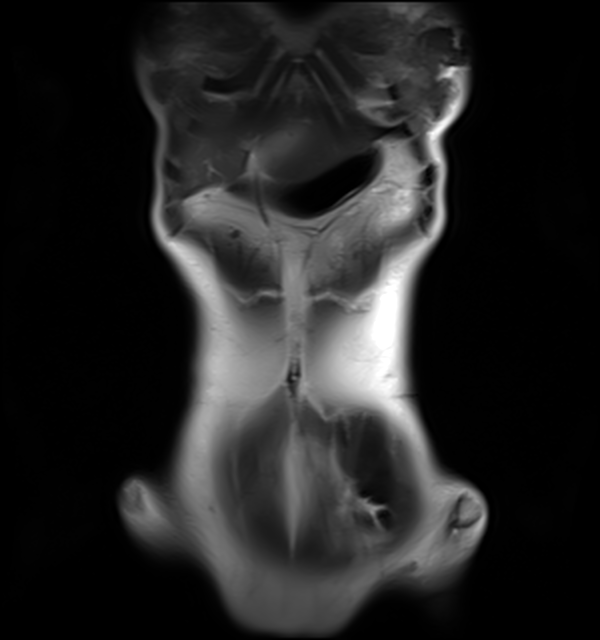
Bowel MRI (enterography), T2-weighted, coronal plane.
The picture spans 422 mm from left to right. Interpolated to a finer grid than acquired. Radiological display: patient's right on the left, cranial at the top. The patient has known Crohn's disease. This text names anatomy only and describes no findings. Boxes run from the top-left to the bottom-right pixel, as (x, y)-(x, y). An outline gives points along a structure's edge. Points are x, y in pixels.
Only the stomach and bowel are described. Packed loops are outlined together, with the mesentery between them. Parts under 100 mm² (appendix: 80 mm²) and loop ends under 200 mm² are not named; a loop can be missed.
Seen on this image: the stomach on both sides of the midline.
The stomach lies at outline (368, 148) (375, 148) (381, 156) (381, 167) (375, 179) (335, 209) (317, 217) (302, 219) (286, 215) (265, 201) (242, 197) (230, 187) (254, 182) (282, 186) (301, 182).